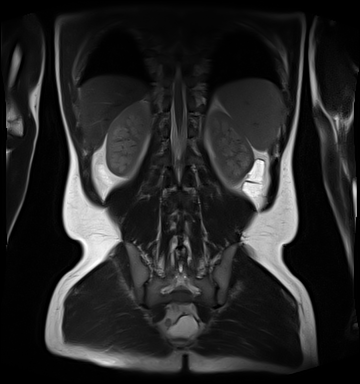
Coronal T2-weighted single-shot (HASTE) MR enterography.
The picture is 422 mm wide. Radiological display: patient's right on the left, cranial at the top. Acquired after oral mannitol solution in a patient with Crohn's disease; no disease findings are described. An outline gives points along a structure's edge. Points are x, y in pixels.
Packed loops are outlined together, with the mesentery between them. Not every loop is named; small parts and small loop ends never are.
This slice shows the descending colon on the left side and the rectum.
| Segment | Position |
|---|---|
| descending colon | outline (257, 158) (264, 160) (265, 171) (262, 187) (259, 193) (256, 196) (250, 197) (242, 191) (241, 185) |
| rectum | outline (183, 312) (194, 315) (198, 320) (199, 329) (196, 334) (189, 338) (173, 338) (167, 334) (167, 329) |